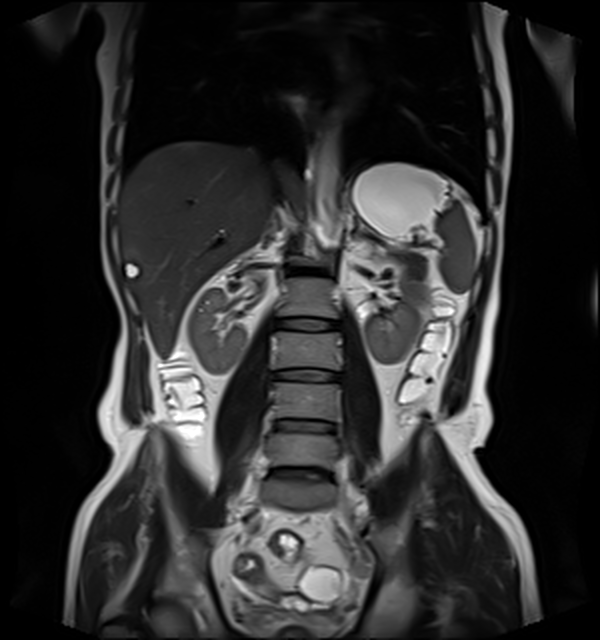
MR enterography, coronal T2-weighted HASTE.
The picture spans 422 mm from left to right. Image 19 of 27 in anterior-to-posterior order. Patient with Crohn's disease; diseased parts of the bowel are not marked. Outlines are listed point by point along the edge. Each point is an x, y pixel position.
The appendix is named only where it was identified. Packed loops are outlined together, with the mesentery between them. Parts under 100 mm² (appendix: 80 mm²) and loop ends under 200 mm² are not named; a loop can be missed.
Stomach and bowel:
- Stomach: outline 384,160 405,160 427,166 449,180 451,197 447,209 437,218 433,233 418,235 411,241 390,239 370,229 356,215 348,195 352,178 362,168
- Small intestine: outline 246,552 255,552 261,558 263,571 278,588 299,592 308,602 323,602 331,607 315,615 296,615 291,609 287,613 278,613 267,607 250,605 232,585 232,576 228,573 230,562, excluding the area inside outline 260,584 265,588 265,591 271,597 264,595 261,591 258,591 257,589 252,589 252,586 259,586
- Ascending colon: outline 176,346 187,352 189,363 201,378 209,412 203,422 203,439 195,457 188,453 174,431 158,383 158,364
- Descending colon: outline 434,286 445,288 455,300 455,337 435,383 411,405 400,407 396,403 396,388 430,319 430,294
- Sigmoid colon: outline 280,528 293,530 303,538 305,543 301,561 284,563 268,549 268,538; outline 308,564 325,564 343,572 345,589 335,601 308,601 303,593 296,591 296,578
- Rectum: outline 284,626 303,626 307,628 311,639 276,639